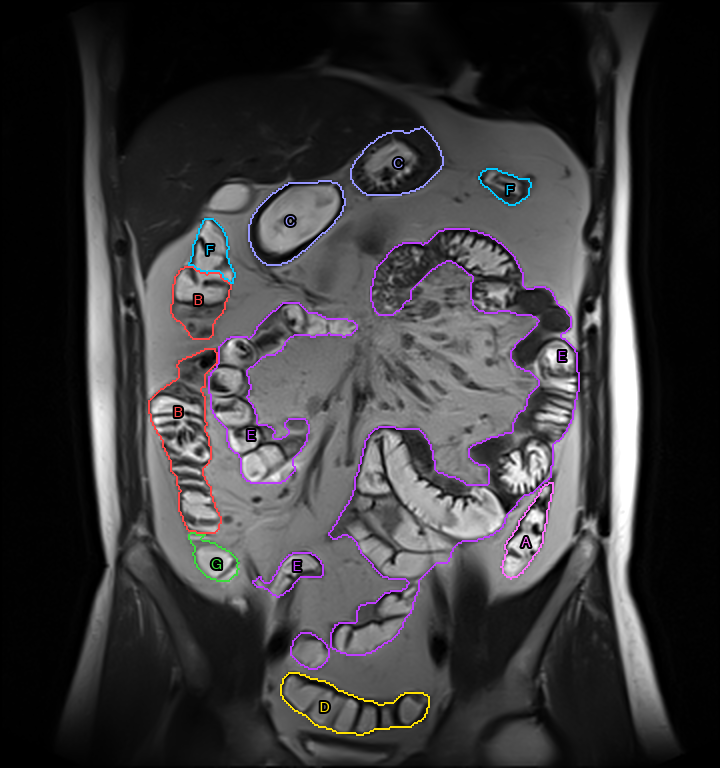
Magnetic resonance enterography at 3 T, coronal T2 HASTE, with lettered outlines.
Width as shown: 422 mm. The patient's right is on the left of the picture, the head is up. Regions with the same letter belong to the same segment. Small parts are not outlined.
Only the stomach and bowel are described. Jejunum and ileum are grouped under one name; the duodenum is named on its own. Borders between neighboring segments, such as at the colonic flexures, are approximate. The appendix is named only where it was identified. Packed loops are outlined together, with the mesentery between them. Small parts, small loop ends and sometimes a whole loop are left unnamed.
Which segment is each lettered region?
A: descending colon
B: ascending colon
C: stomach
D: sigmoid colon
E: small intestine (jejunum and ileum)
F: transverse colon
G: cecum